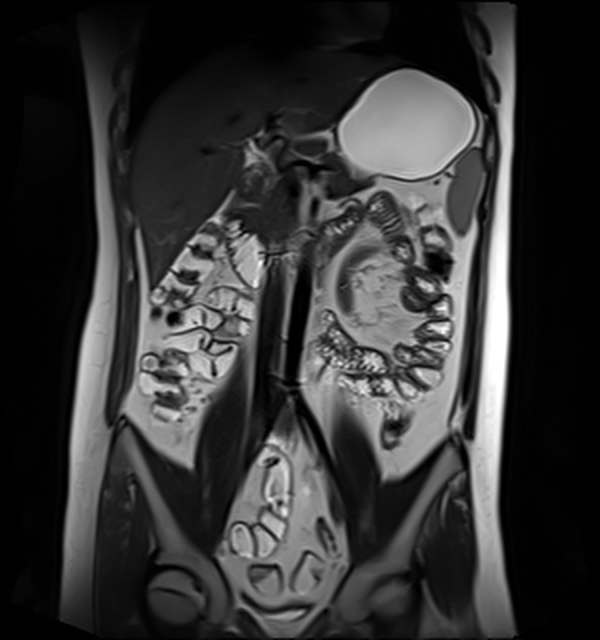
MR enterography, coronal T2-weighted HASTE.
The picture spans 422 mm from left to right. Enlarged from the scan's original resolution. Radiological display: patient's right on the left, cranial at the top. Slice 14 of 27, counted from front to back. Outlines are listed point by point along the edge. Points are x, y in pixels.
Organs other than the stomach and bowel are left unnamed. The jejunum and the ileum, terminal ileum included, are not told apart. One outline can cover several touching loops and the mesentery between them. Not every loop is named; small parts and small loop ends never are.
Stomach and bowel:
- Stomach: outline 242,180 259,180 261,185 251,199 238,201 236,194; outline 398,66 423,68 457,86 477,112 477,133 469,147 451,165 429,179 356,181 336,153 334,126 354,96 374,76
- Duodenum: outline 230,194 235,199 229,211 241,220 246,230 255,232 272,250 297,252 297,261 291,271 283,265 272,267 265,276 263,287 257,291 248,289 236,277 222,245 222,222 218,216 228,205; outline 252,166 263,166 269,172 269,179 265,183 259,179 244,179 242,172; outline 352,204 361,208 361,219 351,237 323,267 316,267 312,263 312,256 318,228 332,218 343,216 344,210
- Small intestine (jejunum and ileum): outline 214,286 233,286 247,294 255,304 255,317 247,335 235,338 239,351 227,373 219,379 204,381 188,371 179,351 166,349 166,336 172,331 170,326 180,323 182,310 190,304 203,302 208,290; outline 268,442 281,446 291,464 291,513 287,520 287,531 269,557 244,559 230,551 228,528 236,520 253,524 258,519 260,508 266,505 262,497 264,468 258,465 256,458 262,446; outline 380,190 389,192 401,210 405,233 415,250 415,265 437,278 441,289 451,296 453,302 451,349 443,360 441,383 413,401 404,401 399,395 388,397 388,400 397,400 401,409 385,415 378,405 381,397 356,399 349,391 340,389 334,381 336,372 324,367 324,360 318,353 320,336 326,331 326,322 322,319 326,310 335,314 339,325 358,346 375,348 387,354 392,362 396,361 392,355 394,346 415,344 414,330 426,319 423,313 412,313 402,305 400,290 406,283 404,266 392,257 382,232 365,217 362,219 362,204; outline 356,248 369,248 371,253 351,276 351,307 346,311 338,301 336,286 346,256
- Cecum: outline 180,398 187,398 189,405 183,419 179,421 158,421 148,411 150,404 156,400
- Ascending colon: outline 164,350 179,352 189,372 187,377 179,380 179,385 185,390 179,399 144,397 136,389 138,362 142,356 148,352 161,356; outline 210,216 221,222 221,245 213,254 211,271 199,284 189,305 181,310 179,323 170,325 163,319 152,321 148,290 160,281 178,252 202,229
- Descending colon: outline 400,412 413,414 411,425 399,436 399,443 393,449 384,449 380,441 380,428 386,418 397,418; outline 414,198 421,198 437,212 437,221 451,238 453,267 447,281 434,277 424,265 424,246 418,235 418,218 412,207
- Sigmoid colon: outline 250,564 279,564 283,570 281,595 262,597 256,593 246,577; outline 304,550 315,552 325,562 325,567 319,583 300,595 290,591 288,582; outline 318,516 325,520 327,527 333,534 333,545 329,549 326,549 318,539 316,533 316,518